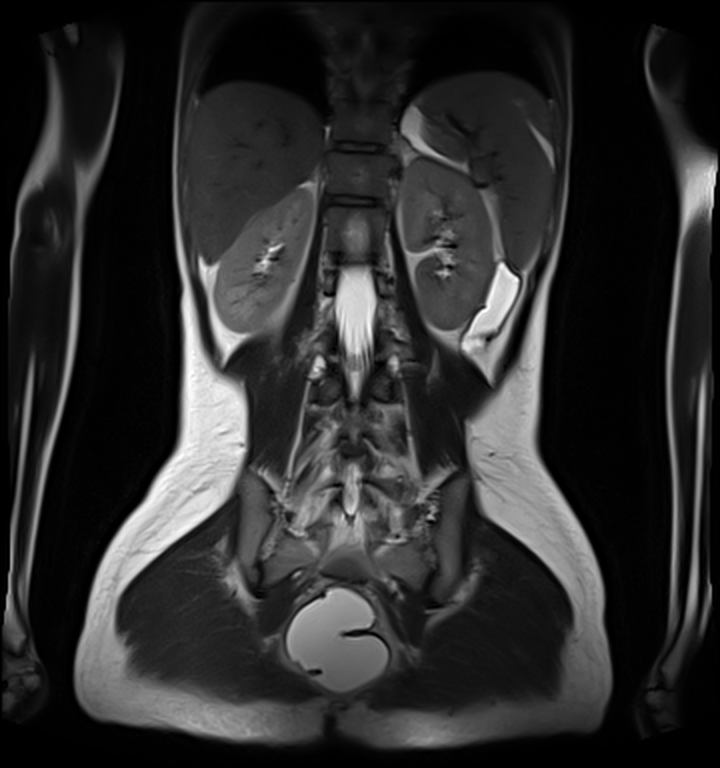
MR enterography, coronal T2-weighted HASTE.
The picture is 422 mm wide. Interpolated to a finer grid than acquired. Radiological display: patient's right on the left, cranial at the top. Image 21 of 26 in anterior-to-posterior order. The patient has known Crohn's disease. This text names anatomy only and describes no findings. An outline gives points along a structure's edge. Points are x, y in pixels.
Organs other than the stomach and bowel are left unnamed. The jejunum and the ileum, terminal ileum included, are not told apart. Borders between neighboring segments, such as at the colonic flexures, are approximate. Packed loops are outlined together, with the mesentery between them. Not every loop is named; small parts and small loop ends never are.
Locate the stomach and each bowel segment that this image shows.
The slice passes through the stomach on the left side, the descending colon on the left side and the rectum.
The stomach occupies outline (410, 102) (417, 102) (429, 118) (427, 139) (431, 145) (460, 162) (465, 160) (469, 166) (467, 173) (460, 175) (457, 167) (420, 155) (406, 143) (398, 133) (398, 118).
The descending colon lies at outline (498, 260) (519, 274) (523, 285) (501, 333) (481, 355) (468, 357) (458, 349) (458, 336) (482, 305).
The rectum occupies outline (324, 588) (367, 598) (377, 610) (375, 631) (391, 648) (387, 671) (349, 693) (332, 693) (314, 683) (282, 649) (282, 632) (292, 614).